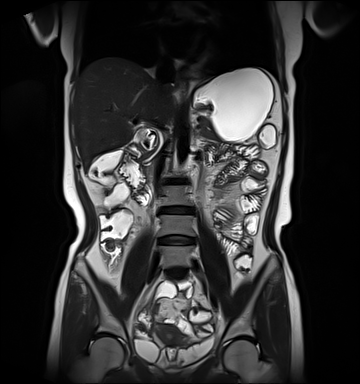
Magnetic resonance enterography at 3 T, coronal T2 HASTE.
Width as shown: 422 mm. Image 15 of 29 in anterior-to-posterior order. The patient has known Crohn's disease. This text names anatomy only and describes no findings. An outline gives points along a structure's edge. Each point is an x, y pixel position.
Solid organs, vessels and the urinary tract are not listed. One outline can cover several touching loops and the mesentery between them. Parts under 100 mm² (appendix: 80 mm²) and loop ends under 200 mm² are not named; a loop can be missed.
Seen on this image: the stomach, the duodenum to the right of the midline, the jejunum/ileum on both sides of the midline, the cecum to the right of the midline, the ascending colon to the right of the midline, the transverse colon on both sides of the midline, the descending colon to the left of the midline and the sigmoid colon.
The stomach lies at outline (248, 66) (261, 67) (274, 84) (274, 100) (271, 109) (249, 141) (243, 144) (231, 144) (220, 141) (206, 116) (206, 110) (198, 111) (192, 107) (192, 91) (217, 74).
Duodenum: outline (140, 124) (156, 127) (163, 136) (162, 146) (150, 159) (150, 164) (145, 166) (145, 176) (148, 182) (153, 186) (152, 197) (145, 207) (142, 207) (133, 200) (130, 188) (118, 174) (118, 169) (125, 154) (123, 149) (131, 142) (134, 128).
Jejunum/ileum, 2 separate parts: outline (165, 279) (173, 283) (189, 280) (193, 284) (193, 296) (192, 299) (186, 300) (181, 289) (174, 296) (173, 300) (161, 297) (156, 301) (159, 313) (156, 314) (153, 311) (150, 329) (152, 339) (160, 347) (168, 345) (177, 348) (187, 346) (185, 336) (179, 332) (179, 329) (175, 325) (172, 323) (162, 323) (165, 318) (180, 313) (186, 314) (188, 322) (192, 324) (193, 328) (195, 325) (210, 322) (213, 326) (215, 337) (210, 352) (206, 354) (198, 363) (178, 369) (160, 369) (154, 364) (142, 360) (135, 351) (134, 342) (131, 338) (136, 313) (148, 303) (151, 292) (154, 290) (158, 282); outline (202, 139) (214, 139) (231, 145) (244, 146) (256, 141) (262, 149) (263, 160) (269, 169) (266, 177) (268, 188) (266, 196) (258, 210) (259, 226) (256, 235) (251, 238) (254, 249) (251, 254) (248, 252) (243, 252) (237, 256) (228, 254) (220, 245) (214, 231) (211, 215) (212, 208) (221, 203) (226, 204) (232, 208) (234, 219) (241, 220) (243, 218) (235, 203) (235, 200) (241, 192) (241, 186) (239, 181) (234, 181) (218, 188) (213, 186) (211, 183) (212, 177) (224, 167) (227, 161) (225, 159) (216, 162) (210, 167) (206, 167) (201, 154) (200, 141).
Cecum: outline (107, 240) (124, 244) (123, 252) (113, 272) (110, 272) (106, 268) (102, 262) (102, 257) (98, 252) (99, 244) (102, 244).
Ascending colon, 2 separate parts: outline (119, 148) (122, 149) (123, 156) (113, 171) (116, 182) (108, 193) (105, 193) (105, 190) (100, 184) (93, 182) (87, 177) (88, 167) (97, 156); outline (121, 206) (126, 207) (134, 215) (133, 224) (128, 236) (123, 242) (115, 242) (113, 239) (109, 238) (102, 243) (98, 243) (99, 213) (109, 213).
The transverse colon appears in 2 parts: outline (120, 182) (127, 185) (129, 196) (125, 202) (122, 203) (117, 208) (106, 210) (102, 204) (102, 199) (106, 195) (105, 194) (108, 194) (113, 189) (116, 183); outline (265, 123) (273, 123) (277, 135) (276, 146) (268, 150) (262, 148) (257, 139) (258, 131).
Descending colon: outline (243, 253) (253, 256) (253, 266) (251, 274) (245, 280) (239, 281) (233, 278) (233, 274) (236, 270) (233, 264) (233, 259).
Sigmoid colon: outline (193, 299) (196, 300) (200, 305) (211, 310) (211, 319) (205, 323) (199, 324) (189, 322) (187, 312) (190, 308) (190, 302).